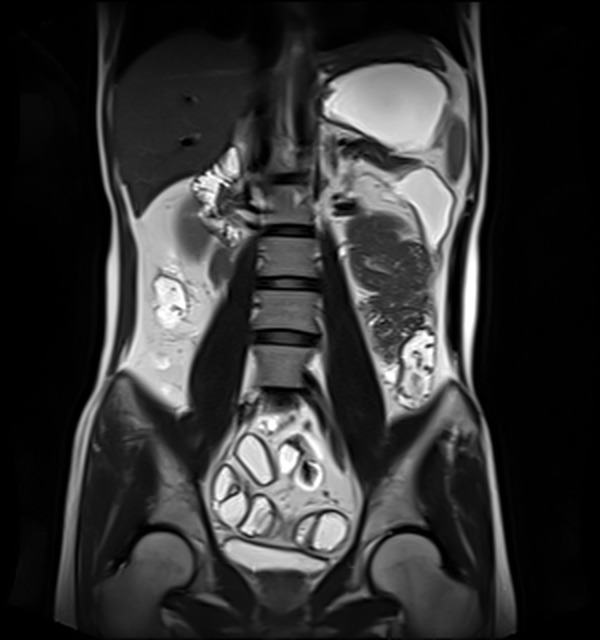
Bowel MRI (enterography), T2-weighted, coronal plane.
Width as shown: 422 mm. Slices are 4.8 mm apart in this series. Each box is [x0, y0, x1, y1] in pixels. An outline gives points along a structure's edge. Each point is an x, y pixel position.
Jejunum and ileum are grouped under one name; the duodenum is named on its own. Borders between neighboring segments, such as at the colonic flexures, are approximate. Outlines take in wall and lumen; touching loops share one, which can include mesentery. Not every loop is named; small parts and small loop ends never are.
The slice passes through the stomach to the left of the midline, the duodenum to the right of the midline, the small intestine (jejunum and ileum) on both sides of the midline, the ascending colon to the right of the midline, the transverse colon to the left of the midline, the descending colon to the left of the midline and the sigmoid colon on both sides of the midline.
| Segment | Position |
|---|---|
| stomach | box [318, 60, 451, 159] |
| duodenum | outline 230,144 239,146 243,158 243,175 221,198 223,213 241,230 241,241 235,249 226,247 196,215 198,206 190,191 190,182 211,166 |
| small intestine (jejunum and ileum) | box [210, 462, 251, 529]; box [276, 434, 323, 491]; outline 344,196 357,198 368,214 391,212 401,216 409,224 409,233 403,237 419,238 433,266 429,280 433,307 428,305 423,310 421,325 401,342 397,350 395,387 386,385 382,379 382,362 372,347 372,334 356,305 364,293 352,275 348,259 348,224 356,218 347,215 330,217 328,213 330,206 |
| ascending colon | box [152, 258, 189, 329] |
| transverse colon | box [390, 166, 445, 207] |
| descending colon | outline 428,306 435,310 435,367 431,389 419,407 404,409 396,399 398,350 402,342 422,325 424,310; outline 446,184 455,194 455,209 449,233 441,244 441,259 436,261 420,239 420,232 410,208 425,206 439,198 444,193 |
| sigmoid colon | box [234, 432, 277, 487]; outline 254,494 265,494 275,504 284,522 295,522 318,510 339,510 349,520 349,535 343,545 331,553 306,549 281,535 246,537 236,528 244,519 |